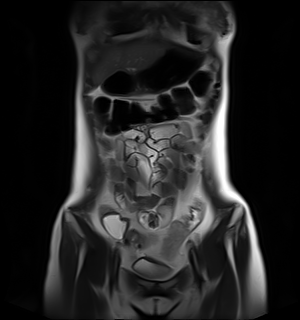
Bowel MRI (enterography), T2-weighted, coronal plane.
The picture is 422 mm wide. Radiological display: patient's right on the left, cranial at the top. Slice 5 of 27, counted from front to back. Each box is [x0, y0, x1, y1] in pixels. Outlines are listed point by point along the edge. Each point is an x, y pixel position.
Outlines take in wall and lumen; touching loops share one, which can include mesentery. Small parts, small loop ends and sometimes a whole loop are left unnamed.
This slice shows the stomach on both sides of the midline, the small intestine on both sides of the midline, the transverse colon on both sides of the midline, the descending colon to the left of the midline and the sigmoid colon.
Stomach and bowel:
- Stomach: outline 178,45 200,52 204,56 201,65 184,82 173,85 166,90 156,93 147,92 127,96 111,95 102,89 103,82 115,72 134,72 147,68 166,50
- Small intestine: outline 102,204 108,205 112,210 121,214 123,217 131,219 131,223 125,231 126,235 131,229 135,229 143,239 148,238 150,235 153,234 156,237 156,243 153,245 150,244 148,246 145,245 142,248 137,248 132,244 125,244 122,239 113,239 99,222 98,208; outline 183,122 186,122 190,125 192,132 191,136 185,139 184,142 190,143 194,141 198,147 198,152 182,153 180,149 176,151 178,153 178,167 186,173 186,184 182,189 175,188 178,191 178,196 173,207 172,217 169,223 164,227 145,228 138,222 136,213 132,213 128,207 121,208 115,201 115,198 108,186 111,180 107,174 106,160 116,157 114,141 117,140 119,136 121,136 124,132 131,128 148,128 165,123 174,123 179,125, not counting the area inside outline 120,161 123,161 122,168 121,167 121,166 120,165, outline 171,161 174,162 174,165 176,168 172,171 171,174 171,183 174,186 173,186 169,182 162,181 162,180 167,174 168,168 172,165, outline 136,179 137,179 139,182 141,182 142,184 147,188 148,192 150,192 150,195 148,196 136,195 136,191 137,190, outline 124,180 125,180 125,182 124,183 124,190 124,186 123,185 122,183 121,183 120,182 115,182 121,182 and outline 161,198 162,198 162,200 163,201 161,203 160,203 156,207 155,207 156,206 156,205 158,203 158,202 160,200 160,199; box [184, 155, 194, 172]
- Transverse colon: outline 200,70 208,71 211,74 212,80 204,96 194,97 197,107 192,113 180,115 176,119 163,122 146,121 141,124 135,124 127,130 115,135 108,135 104,132 94,110 94,100 98,96 108,97 112,101 114,99 119,99 129,102 137,102 146,111 149,111 151,106 158,104 157,98 159,95 169,94 171,90 176,87 188,87 189,79
- Descending colon: box [189, 200, 206, 222]
- Sigmoid colon: outline 187,214 189,214 196,222 200,223 187,235 176,249 171,253 166,253 164,251 164,241 168,236 171,224